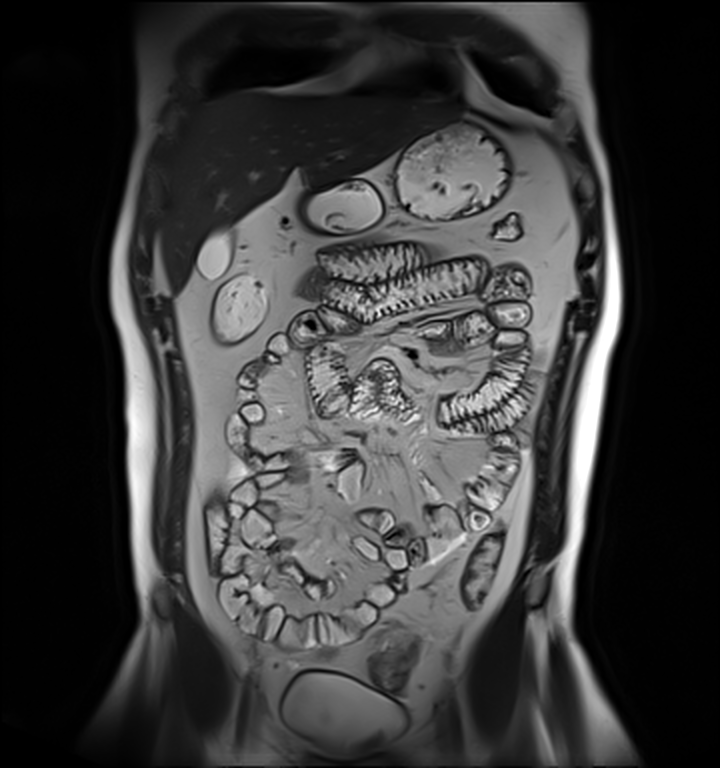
Bowel MRI (enterography), T2-weighted, coronal plane.
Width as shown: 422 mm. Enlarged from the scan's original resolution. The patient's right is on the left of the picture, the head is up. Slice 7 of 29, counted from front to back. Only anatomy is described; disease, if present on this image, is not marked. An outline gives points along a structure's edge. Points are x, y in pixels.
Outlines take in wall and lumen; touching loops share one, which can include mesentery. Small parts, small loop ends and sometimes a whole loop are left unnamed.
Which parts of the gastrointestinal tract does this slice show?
This slice shows the stomach on both sides, the small intestine on both sides, the transverse colon on both sides, the descending colon on the left side and the sigmoid colon.
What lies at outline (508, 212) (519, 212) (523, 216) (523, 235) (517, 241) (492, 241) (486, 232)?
Transverse colon.
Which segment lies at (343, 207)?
Stomach.
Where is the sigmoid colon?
Outline (398, 626) (409, 626) (421, 634) (419, 659) (407, 680) (405, 695) (382, 691) (368, 679) (366, 671) (368, 654) (388, 630); outline (474, 556) (490, 564) (499, 563) (485, 601) (479, 611) (472, 613) (460, 599) (458, 580) (466, 567) (466, 560).
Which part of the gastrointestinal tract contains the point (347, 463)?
Small intestine.
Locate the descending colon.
Outline (498, 516) (507, 522) (507, 541) (501, 559) (490, 563) (475, 555) (468, 557) (478, 536) (489, 530).